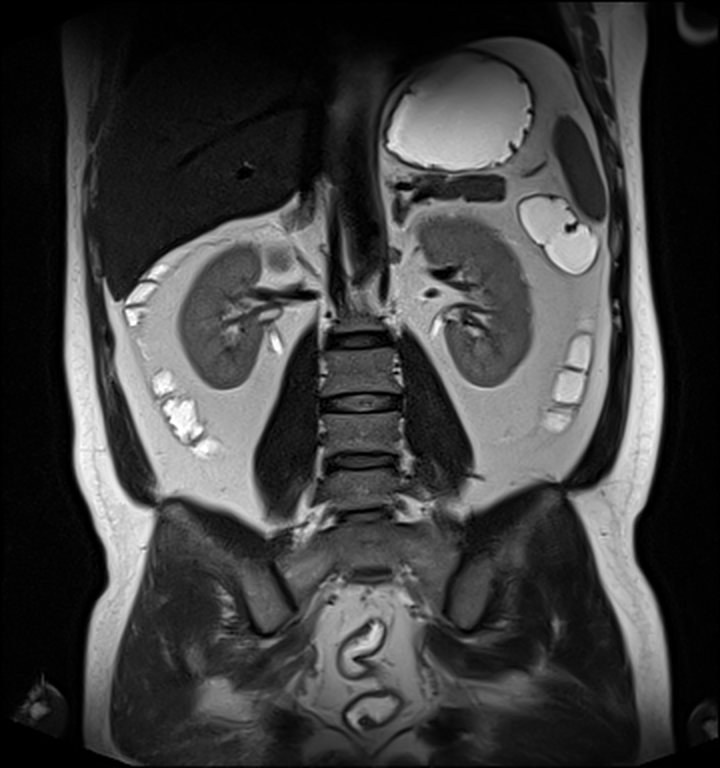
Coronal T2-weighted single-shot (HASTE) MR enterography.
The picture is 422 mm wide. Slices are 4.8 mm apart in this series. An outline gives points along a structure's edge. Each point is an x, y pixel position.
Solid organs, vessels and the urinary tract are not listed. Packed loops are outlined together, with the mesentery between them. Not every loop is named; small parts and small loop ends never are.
The slice passes through the stomach, the ascending colon on the right side, the descending colon on the left side, the sigmoid colon and the rectum.
Stomach: outline 458,48 479,48 515,64 533,88 535,121 525,143 505,165 459,173 408,167 382,145 388,112 418,72 442,54.
The ascending colon lies in 2 separate regions: outline 156,266 161,266 163,273 155,291 145,302 145,311 137,326 143,332 153,357 142,361 130,335 134,328 128,327 122,319 122,302 136,282; outline 158,370 169,370 177,393 195,400 197,413 205,422 205,431 217,440 217,449 209,457 202,459 192,455 170,433 160,406 148,389 150,378.
Descending colon, 2 separate parts: outline 534,192 565,196 577,217 599,236 597,261 585,275 576,277 558,271 520,227 516,204 522,196; outline 584,318 593,322 595,332 595,361 587,393 573,423 563,433 550,433 540,420 550,405 552,378 562,365 568,338.
The sigmoid colon lies at outline 372,616 381,618 387,626 385,643 375,653 364,645 357,633 352,633.
The rectum appears in 2 parts: outline 350,634 357,634 363,645 373,650 373,655 367,659 377,666 375,675 350,681 338,673 336,652 340,642; outline 378,688 393,688 401,694 405,700 401,713 385,727 361,735 346,729 340,714 348,700.